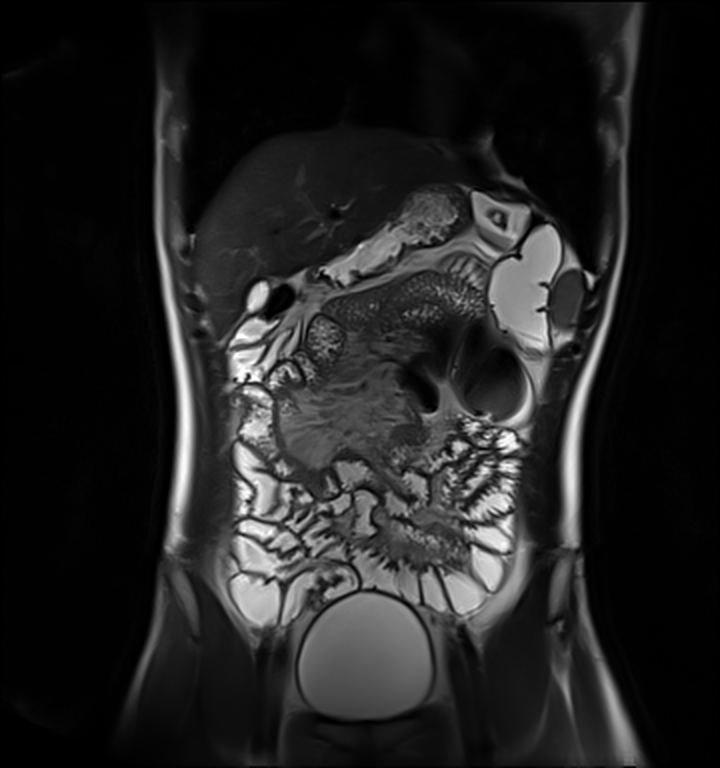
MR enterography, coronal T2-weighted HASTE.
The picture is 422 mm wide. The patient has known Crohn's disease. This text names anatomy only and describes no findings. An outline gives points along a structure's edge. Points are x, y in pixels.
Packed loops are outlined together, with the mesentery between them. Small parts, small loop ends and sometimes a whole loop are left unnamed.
The slice passes through the stomach on both sides of the midline, the small intestine on both sides of the midline, the ascending colon on the patient's right, the transverse colon on both sides of the midline, the descending colon on the patient's left and the sigmoid colon.
Stomach and bowel:
- Stomach: outline (432, 180) (453, 182) (469, 190) (473, 227) (439, 247) (416, 249) (387, 273) (347, 289) (306, 281) (310, 268) (371, 232) (394, 213) (410, 188)
- Small intestine: outline (458, 250) (471, 252) (489, 264) (483, 313) (446, 317) (427, 336) (425, 351) (399, 367) (360, 345) (357, 349) (367, 364) (365, 371) (349, 383) (298, 389) (293, 394) (297, 411) (279, 420) (279, 435) (288, 456) (310, 470) (319, 470) (344, 448) (379, 468) (392, 428) (403, 424) (408, 416) (421, 416) (434, 440) (442, 437) (446, 412) (452, 408) (461, 408) (474, 420) (494, 428) (513, 428) (525, 440) (515, 510) (517, 533) (511, 555) (503, 560) (505, 573) (497, 589) (469, 617) (408, 605) (379, 591) (356, 591) (333, 603) (304, 609) (283, 629) (252, 629) (226, 591) (224, 558) (232, 535) (232, 464) (228, 450) (238, 425) (238, 418) (228, 407) (228, 392) (232, 386) (261, 382) (278, 360) (289, 358) (302, 341) (306, 322) (326, 300) (420, 270) (433, 270) (446, 254), excluding the area inside outline (376, 508) (381, 508) (383, 510) (381, 515) (389, 520) (389, 531) (391, 532) (389, 539) (392, 542) (401, 544) (404, 548) (408, 544) (417, 546) (424, 556) (441, 556) (443, 561) (441, 563) (418, 565) (411, 555) (392, 559) (388, 550) (381, 543) (379, 545) (364, 545) (362, 543) (364, 538) (375, 538) (384, 529) (384, 526) (379, 521) (372, 521) (372, 512), outline (350, 510) (355, 512) (355, 517) (351, 520) (345, 535) (340, 537) (338, 535) (338, 520) (343, 518) and outline (422, 512) (429, 512) (430, 514) (433, 514) (435, 519) (427, 525) (418, 523) (416, 521) (416, 516)
- Ascending colon: outline (282, 282) (295, 288) (297, 301) (279, 319) (260, 315) (258, 310) (264, 305) (270, 290)
- Transverse colon: outline (252, 312) (270, 320) (285, 316) (284, 326) (301, 320) (303, 335) (299, 345) (289, 355) (280, 357) (261, 381) (234, 385) (226, 375) (224, 344); outline (470, 188) (494, 200) (529, 200) (541, 216) (521, 247) (493, 265) (478, 251) (480, 238) (472, 221)
- Descending colon: outline (540, 218) (559, 230) (565, 255) (549, 290) (547, 311) (553, 347) (543, 357) (528, 357) (496, 325) (486, 290) (492, 266) (515, 254)
- Sigmoid colon: outline (450, 316) (469, 316) (481, 322) (486, 330) (517, 350) (535, 388) (535, 407) (525, 425) (494, 427) (474, 419) (458, 403) (449, 377) (435, 382) (439, 394) (435, 409) (425, 413) (414, 409) (396, 372) (426, 351) (428, 338)